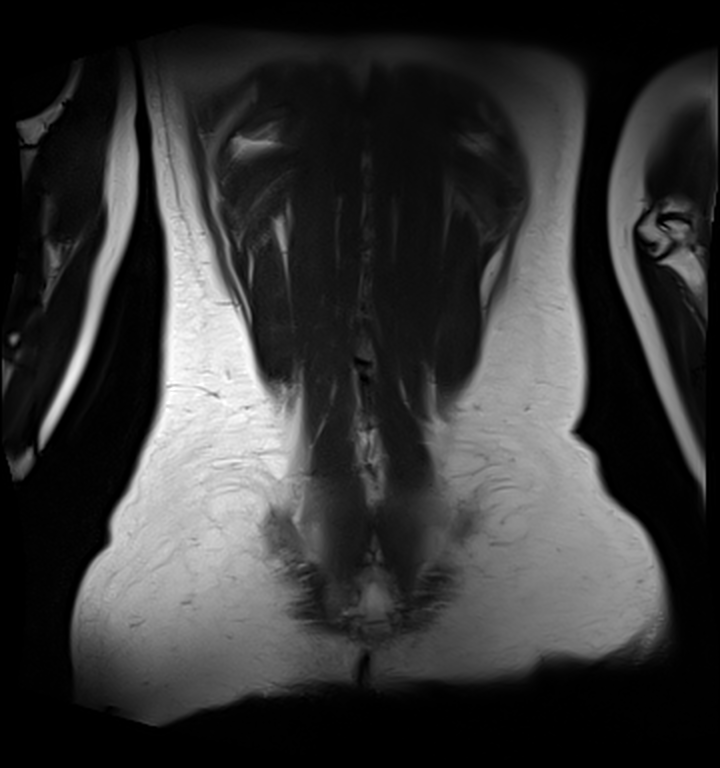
MR enterography, coronal T2-weighted HASTE.
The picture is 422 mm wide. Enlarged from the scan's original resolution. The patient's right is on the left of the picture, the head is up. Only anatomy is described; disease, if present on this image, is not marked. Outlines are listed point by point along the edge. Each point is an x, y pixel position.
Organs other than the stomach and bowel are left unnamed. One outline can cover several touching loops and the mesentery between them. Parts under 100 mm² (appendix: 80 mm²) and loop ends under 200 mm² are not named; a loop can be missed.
None of the segments from stomach to rectum is seen here.